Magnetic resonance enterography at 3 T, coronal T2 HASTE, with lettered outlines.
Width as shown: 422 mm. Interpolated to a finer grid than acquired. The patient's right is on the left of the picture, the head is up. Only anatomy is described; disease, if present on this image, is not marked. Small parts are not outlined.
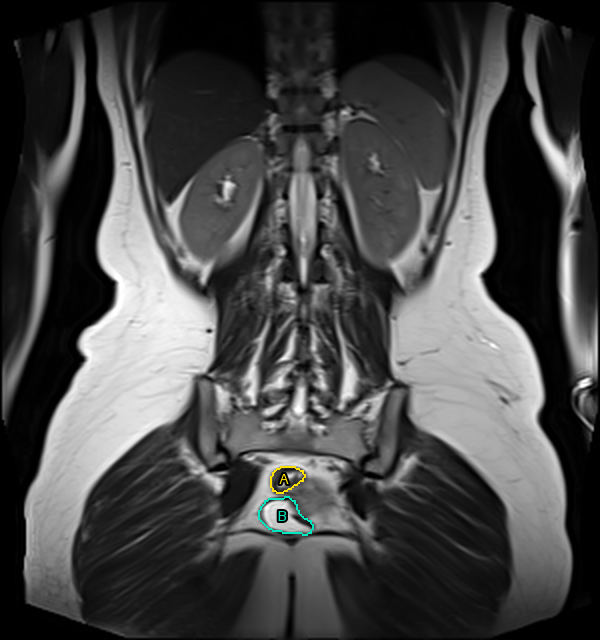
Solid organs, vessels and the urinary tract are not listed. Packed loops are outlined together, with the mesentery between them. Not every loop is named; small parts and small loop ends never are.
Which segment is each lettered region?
A: sigmoid colon
B: rectum